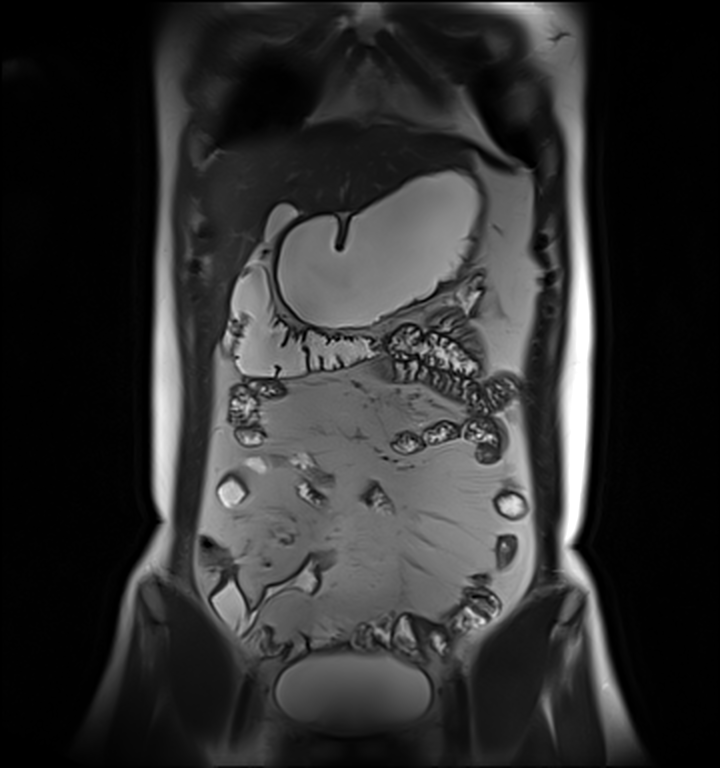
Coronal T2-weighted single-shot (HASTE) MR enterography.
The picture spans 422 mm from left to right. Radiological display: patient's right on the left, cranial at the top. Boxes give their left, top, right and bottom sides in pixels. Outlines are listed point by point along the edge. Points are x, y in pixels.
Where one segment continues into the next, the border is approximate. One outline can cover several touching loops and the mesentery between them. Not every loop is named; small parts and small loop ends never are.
This slice shows the stomach on both sides of the midline, the small bowel on both sides of the midline, the cecum to the right of the midline, the ascending colon to the right of the midline and the transverse colon on both sides of the midline.
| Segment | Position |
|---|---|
| stomach | box left=274, top=166, right=487, bottom=331 |
| small bowel | outline (330, 548) (335, 548) (339, 555) (329, 566) (321, 589) (317, 593) (306, 593) (300, 585) (278, 591) (253, 618) (253, 627) (258, 632) (269, 624) (276, 640) (291, 640) (297, 646) (306, 641) (300, 634) (314, 642) (325, 642) (344, 634) (349, 636) (360, 622) (375, 622) (388, 614) (413, 612) (424, 620) (435, 620) (472, 574) (485, 574) (489, 578) (491, 593) (501, 602) (501, 611) (477, 633) (456, 641) (449, 655) (430, 653) (421, 665) (406, 663) (391, 649) (387, 653) (369, 655) (351, 651) (310, 653) (291, 665) (283, 659) (248, 659) (240, 651) (238, 640) (250, 630) (238, 635) (212, 611) (212, 596) (222, 570) (230, 562) (237, 566) (237, 585) (247, 603) (253, 606) (264, 597) (264, 590) (272, 582) (295, 576) (310, 558); box left=214, top=470, right=249, bottom=509; box left=226, top=378, right=287, bottom=447; box left=244, top=456, right=265, bottom=471; outline (296, 452) (309, 452) (324, 472) (333, 474) (333, 485) (323, 488) (327, 496) (325, 507) (312, 507) (296, 495) (294, 486) (302, 472) (288, 461); box left=360, top=480, right=393, bottom=511; outline (446, 306) (465, 314) (481, 338) (483, 373) (479, 379) (483, 382) (498, 372) (511, 372) (519, 380) (517, 399) (497, 414) (507, 432) (507, 447) (493, 465) (480, 465) (474, 457) (474, 442) (463, 437) (428, 445) (411, 455) (400, 455) (390, 447) (398, 432) (419, 432) (438, 420) (459, 424) (468, 417) (465, 405) (423, 383) (392, 383) (378, 373) (378, 360) (384, 355) (384, 344) (378, 338) (404, 322) (423, 326) (432, 312); box left=492, top=482, right=527, bottom=519; box left=494, top=534, right=515, bottom=569 |
| cecum | outline (198, 538) (199, 543) (214, 554) (224, 551) (222, 544) (231, 554) (231, 561) (217, 577) (210, 577) (198, 561) |
| ascending colon | outline (202, 534) (207, 534) (210, 538) (219, 540) (223, 546) (223, 551) (221, 553) (214, 553) (209, 547) (202, 545) (200, 543) (200, 536); outline (230, 310) (239, 314) (239, 327) (233, 342) (233, 359) (226, 361) (218, 349) (218, 336) |
| transverse colon | outline (246, 264) (267, 268) (277, 311) (288, 324) (319, 328) (330, 334) (371, 334) (381, 353) (351, 369) (322, 371) (291, 381) (242, 377) (232, 365) (240, 314) (230, 309) (226, 317) (226, 298) (232, 278); outline (480, 270) (485, 272) (487, 293) (477, 317) (468, 317) (459, 309) (442, 303) (456, 290) (463, 290) (468, 278) |